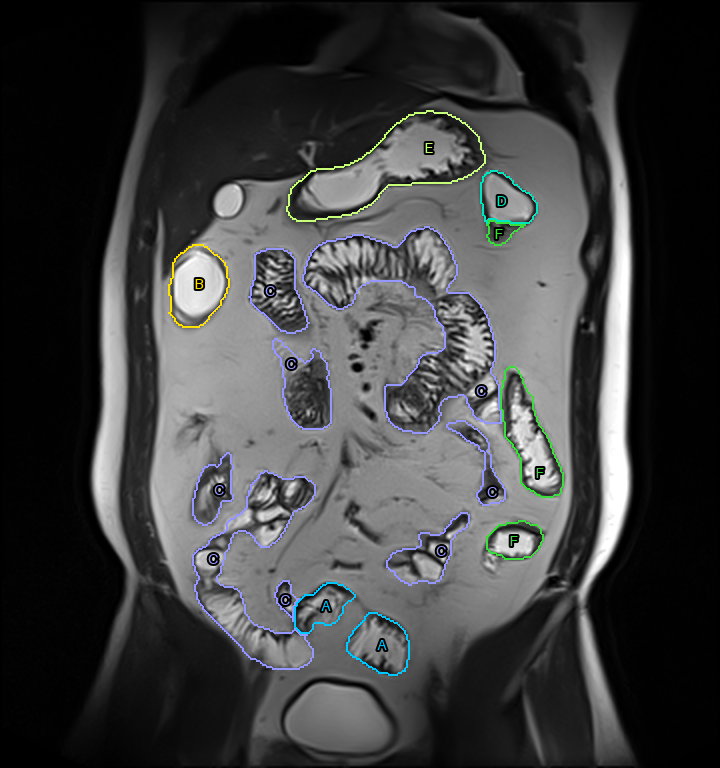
Coronal T2-weighted single-shot (HASTE) MR enterography, with lettered outlines.
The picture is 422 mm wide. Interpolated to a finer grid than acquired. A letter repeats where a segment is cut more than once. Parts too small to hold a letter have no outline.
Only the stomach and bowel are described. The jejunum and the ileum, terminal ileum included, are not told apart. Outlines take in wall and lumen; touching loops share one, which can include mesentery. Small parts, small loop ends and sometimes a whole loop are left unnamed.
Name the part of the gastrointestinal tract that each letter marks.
A: sigmoid colon
B: ascending colon
C: small bowel
D: transverse colon
E: stomach
F: descending colon